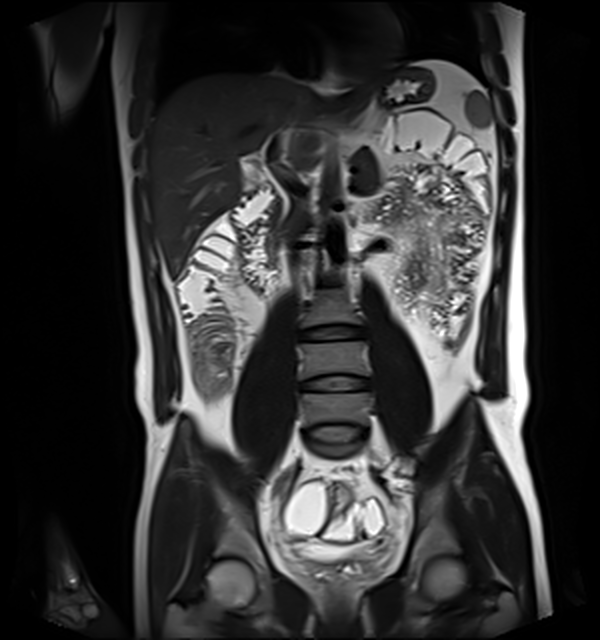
Coronal T2-weighted MRI of the abdomen and pelvis (MR enterography).
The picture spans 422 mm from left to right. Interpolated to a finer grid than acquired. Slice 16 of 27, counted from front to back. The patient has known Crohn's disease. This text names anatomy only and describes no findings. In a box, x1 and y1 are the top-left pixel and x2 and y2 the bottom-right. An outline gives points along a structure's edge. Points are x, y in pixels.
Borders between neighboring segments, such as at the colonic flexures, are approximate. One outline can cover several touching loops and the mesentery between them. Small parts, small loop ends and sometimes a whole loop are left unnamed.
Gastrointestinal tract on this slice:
- Stomach: box x1=378 y1=66 x2=437 y2=111
- Duodenum: box x1=228 y1=180 x2=283 y2=295
- Small bowel: outline 222,344 235,346 231,373 224,373 214,365 212,352; outline 406,162 423,162 445,168 447,175 455,178 487,222 483,249 473,256 479,264 479,277 471,286 475,292 471,309 463,319 451,324 451,335 443,342 443,347 432,333 429,321 404,319 404,304 394,297 384,277 384,270 398,253 400,242 379,229 366,227 360,217 366,204 382,197 392,166
- Cecum: outline 204,352 213,356 213,365 218,370 231,374 229,389 213,403 206,403 198,395 190,375 190,360
- Ascending colon: box x1=174 y1=222 x2=237 y2=359
- Transverse colon: box x1=378 y1=106 x2=455 y2=159
- Descending colon: outline 456,130 471,134 475,147 481,148 487,158 491,182 489,221 486,221 482,210 462,189 456,178 448,175 446,168 436,161 440,152 456,135; outline 474,298 475,317 471,324 469,337 465,340 459,353 454,355 447,349 444,349 444,342 446,340 455,340 458,337 458,330 462,327 462,322 466,319 466,314 470,313
- Sigmoid colon: box x1=284 y1=476 x2=387 y2=545